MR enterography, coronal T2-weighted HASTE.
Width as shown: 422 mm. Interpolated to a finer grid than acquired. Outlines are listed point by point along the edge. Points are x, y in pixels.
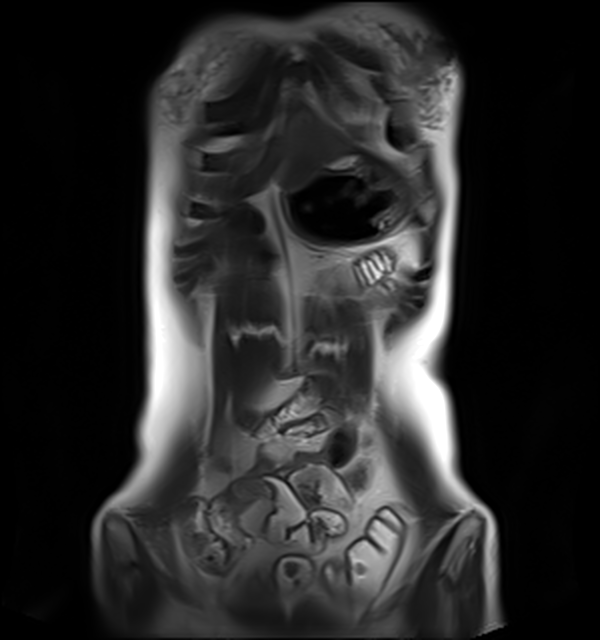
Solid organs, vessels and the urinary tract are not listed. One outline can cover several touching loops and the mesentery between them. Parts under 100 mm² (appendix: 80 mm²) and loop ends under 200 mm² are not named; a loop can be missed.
Seen on this image: the stomach, the small bowel on both sides of the midline, the transverse colon and the sigmoid colon to the left of the midline.
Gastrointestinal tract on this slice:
- Stomach: outline (362, 162) (375, 162) (386, 174) (399, 174) (407, 180) (409, 199) (405, 204) (405, 215) (397, 224) (399, 231) (361, 247) (322, 245) (294, 233) (284, 213) (284, 196) (290, 184) (316, 170) (355, 170)
- Small bowel: outline (346, 422) (355, 428) (355, 451) (339, 471) (361, 468) (367, 476) (367, 485) (353, 494) (351, 503) (335, 506) (347, 518) (347, 531) (341, 537) (330, 539) (323, 551) (311, 554) (315, 571) (309, 585) (276, 589) (271, 583) (250, 583) (256, 572) (269, 574) (274, 562) (290, 551) (281, 543) (266, 541) (258, 531) (264, 516) (270, 511) (269, 505) (258, 505) (241, 518) (241, 527) (251, 534) (253, 543) (227, 573) (208, 573) (195, 557) (186, 553) (184, 534) (194, 515) (196, 500) (213, 498) (230, 482) (255, 470) (260, 460) (269, 464) (269, 467) (265, 463) (259, 466) (257, 471) (261, 474) (289, 464) (296, 452) (319, 452) (326, 445) (328, 436); outline (310, 374) (325, 376) (333, 386) (333, 395) (343, 402) (343, 417) (327, 431) (311, 437) (254, 437) (238, 425) (238, 412) (251, 410) (267, 414) (275, 410) (298, 391) (304, 378), not counting the area inside outline (312, 406) (319, 406) (319, 409) (316, 409) (315, 411) (308, 413) (306, 410) (308, 408) (311, 408); outline (384, 246) (393, 248) (397, 254) (397, 267) (393, 272) (397, 289) (393, 293) (362, 287) (352, 273) (352, 262) (356, 258)
- Transverse colon: outline (240, 204) (249, 204) (259, 210) (265, 220) (265, 237) (279, 256) (279, 263) (269, 273) (256, 273) (244, 263) (242, 246) (234, 235) (230, 219) (230, 212)
- Sigmoid colon: outline (394, 504) (409, 510) (409, 529) (405, 532) (399, 559) (377, 599) (369, 605) (352, 607) (324, 587) (320, 577) (322, 566) (328, 560) (343, 562) (346, 546) (364, 533) (366, 522) (374, 512) (380, 506)